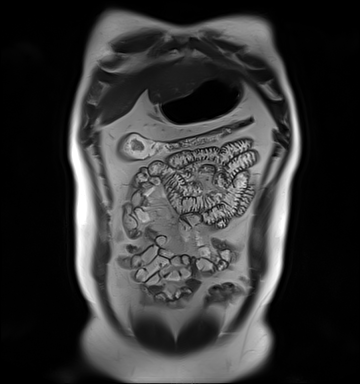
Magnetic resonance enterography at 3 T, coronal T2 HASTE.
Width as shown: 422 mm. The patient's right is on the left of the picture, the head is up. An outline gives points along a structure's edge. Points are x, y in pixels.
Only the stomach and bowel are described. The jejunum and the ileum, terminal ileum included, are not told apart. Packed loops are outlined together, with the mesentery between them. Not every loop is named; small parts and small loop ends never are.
The slice passes through the stomach, the small intestine (jejunum and ileum) on both sides of the midline, the transverse colon on both sides of the midline and the sigmoid colon on the patient's left.
The stomach is seen at outline 223,73 236,74 243,88 243,94 230,111 212,119 186,124 174,124 163,116 160,111 162,103 174,97 185,95 202,82.
Small intestine (jejunum and ileum), 2 separate parts: outline 196,226 200,232 203,245 210,250 210,257 208,261 213,262 216,259 217,250 211,243 211,239 217,238 221,241 226,239 233,246 237,256 236,261 234,263 230,262 226,268 219,269 211,276 203,277 201,275 199,280 201,284 189,300 184,299 182,296 179,299 178,302 183,307 182,308 168,308 165,305 147,306 140,303 139,301 143,293 140,285 144,283 133,280 130,273 143,268 137,266 125,269 116,260 119,256 131,257 136,254 126,250 126,244 129,243 132,246 139,247 140,250 136,254 145,250 149,245 154,244 145,236 145,228 148,227 151,230 156,231 158,235 166,237 166,243 159,248 169,250 174,256 187,254 192,257 200,258 198,249 196,248 197,241 194,232, excluding the area inside outline 160,264 162,268 168,266 171,264 175,266 181,265 182,264 186,265 185,267 181,268 178,272 176,269 174,269 168,272 166,274 164,274 162,277 167,282 179,281 183,279 187,279 185,281 185,283 188,286 188,287 187,286 182,286 181,287 180,286 179,288 174,292 173,295 166,286 166,285 161,282; outline 246,136 252,138 252,145 248,149 256,150 260,159 256,164 246,169 249,171 249,181 246,184 254,186 254,196 241,217 235,215 229,221 229,225 221,229 214,229 213,224 207,224 203,220 192,227 188,240 185,241 179,228 179,217 182,215 171,205 170,199 165,192 166,186 162,182 156,184 154,189 145,198 148,202 147,206 140,207 149,216 147,223 140,221 132,210 132,215 137,222 136,229 141,233 140,237 131,238 126,236 122,226 123,204 131,202 131,196 136,190 131,183 131,179 139,172 140,168 146,168 153,160 160,160 166,165 164,161 165,157 184,149 193,151 200,147 210,146 216,146 221,149 222,144 226,141 233,141, excluding the area inside outline 211,159 213,159 214,161 216,162 217,163 220,163 221,165 223,165 221,166 221,167 219,170 217,169 217,168 215,166 214,162 212,160 209,160 and outline 196,169 198,169 198,172 203,175 204,177 212,178 212,181 216,187 226,188 230,186 229,188 227,190 222,191 216,189 209,193 203,193 203,185 201,182 187,182 192,180 194,177 193,174 190,172 193,172.
The transverse colon occupies outline 251,116 254,119 254,121 251,123 238,129 234,133 227,135 224,138 209,143 198,144 190,148 182,148 175,151 162,152 151,155 143,160 133,161 120,159 116,152 116,144 118,140 126,133 137,132 144,137 153,139 155,141 172,141 182,137 192,136 197,133 212,130 230,123 232,120 238,121.
The sigmoid colon occupies outline 225,282 239,285 243,291 242,295 238,296 235,302 229,302 227,307 214,303 204,308 203,298 205,295 209,294 208,289 216,284 220,285.